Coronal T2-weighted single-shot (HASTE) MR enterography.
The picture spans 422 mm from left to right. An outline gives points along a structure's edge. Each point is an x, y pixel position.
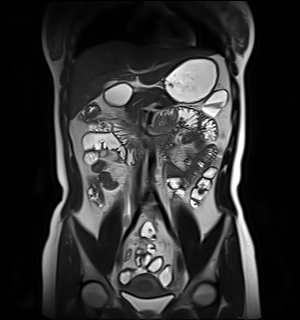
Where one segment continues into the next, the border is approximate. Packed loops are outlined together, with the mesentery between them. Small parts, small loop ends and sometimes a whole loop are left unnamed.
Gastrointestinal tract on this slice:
- Stomach: outline 196,57 211,58 216,62 219,74 214,90 207,97 198,102 177,102 167,94 163,87 162,81 164,77 180,62
- Duodenum: outline 121,82 127,82 133,86 134,93 123,106 109,106 103,99 104,89 109,85 114,85; outline 140,142 141,144 144,145 142,155 139,156 133,164 128,164 128,147 130,145 135,147; outline 163,111 166,111 170,120 167,126 163,128 156,128 153,125 153,120 157,114
- Jejunum/ileum: outline 97,118 120,123 129,138 126,163 118,161 118,154 114,150 109,150 104,156 100,158 106,163 104,170 108,172 112,179 118,183 118,185 112,190 108,190 100,184 97,174 92,171 91,167 86,164 82,159 84,150 81,144 81,138 89,130 88,122; outline 148,243 154,244 155,251 153,253 149,263 145,266 147,272 136,275 127,284 121,284 117,278 119,272 125,268 134,269 136,267 134,260 135,250 137,248 141,248 145,251 146,245; outline 177,106 186,106 201,110 206,115 215,120 217,124 217,137 212,142 218,150 215,153 215,157 211,163 201,172 201,174 196,178 194,183 186,190 185,199 172,201 172,190 165,182 166,176 163,170 164,165 167,161 170,161 179,168 183,169 185,165 183,160 185,158 186,149 189,146 188,144 180,143 177,138 173,137 172,135 173,125 170,116 165,110
- Ascending colon: outline 81,112 89,114 92,116 88,121 80,120 78,118 78,116; outline 90,177 94,177 96,179 102,190 104,203 100,208 98,208 94,203 88,200 87,181
- Transverse colon: outline 92,102 95,102 100,108 100,111 93,116 89,113 82,111; outline 218,89 225,89 228,93 228,99 226,104 221,108 220,111 215,116 212,117 202,110 202,103 215,90
- Descending colon: outline 220,144 222,144 223,146 221,148 222,160 215,176 212,179 211,188 202,205 197,209 192,209 187,202 190,190 201,176 202,172 213,164 216,157 216,153 219,150 218,146
- Sigmoid colon: outline 145,221 148,221 156,227 155,239 152,241 141,238 138,235 138,230; outline 154,256 161,256 163,258 163,268 167,264 171,265 173,268 173,280 166,287 163,287 159,282 158,274 159,270 157,272 150,272 146,267